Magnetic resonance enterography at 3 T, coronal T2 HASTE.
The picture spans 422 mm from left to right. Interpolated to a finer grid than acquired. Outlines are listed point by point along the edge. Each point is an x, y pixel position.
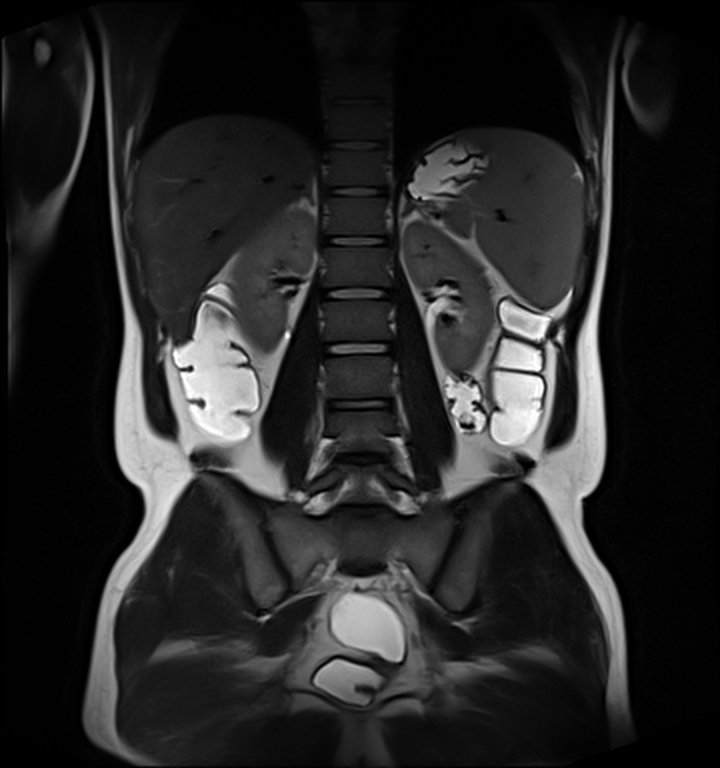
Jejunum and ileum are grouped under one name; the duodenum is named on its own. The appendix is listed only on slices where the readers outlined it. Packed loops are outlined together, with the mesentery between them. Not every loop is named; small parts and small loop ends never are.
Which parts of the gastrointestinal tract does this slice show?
Seen on this image: the stomach on the left side, the small intestine (jejunum and ileum) on the left side, the ascending colon on the right side, the descending colon on the left side and the rectum.
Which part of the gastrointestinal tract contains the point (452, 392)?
Small intestine (jejunum and ileum).
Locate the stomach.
Outline 452,136 463,136 481,146 489,158 487,171 459,197 414,201 406,193 414,166 424,152.
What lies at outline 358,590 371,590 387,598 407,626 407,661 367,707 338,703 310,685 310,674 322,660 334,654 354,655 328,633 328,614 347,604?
Rectum.
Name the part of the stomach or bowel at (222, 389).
Ascending colon.
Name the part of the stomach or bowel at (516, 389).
Descending colon.